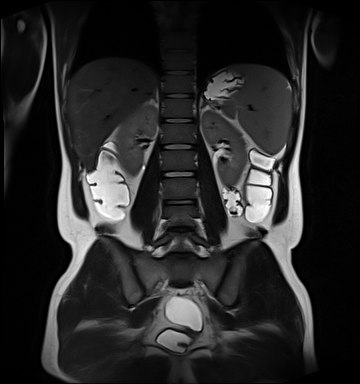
Magnetic resonance enterography at 3 T, coronal T2 HASTE.
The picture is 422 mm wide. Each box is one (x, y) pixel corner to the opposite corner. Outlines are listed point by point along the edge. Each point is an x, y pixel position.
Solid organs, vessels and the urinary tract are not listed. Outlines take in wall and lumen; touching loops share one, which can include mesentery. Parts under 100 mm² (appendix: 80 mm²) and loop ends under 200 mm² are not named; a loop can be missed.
The stomach lies at box (203, 68) to (244, 100).
The small intestine is seen at box (221, 187) to (242, 216).
Ascending colon: box (85, 141) to (130, 223).
The descending colon occupies box (242, 148) to (275, 223).
The rectum is seen at box (155, 295) to (203, 353).